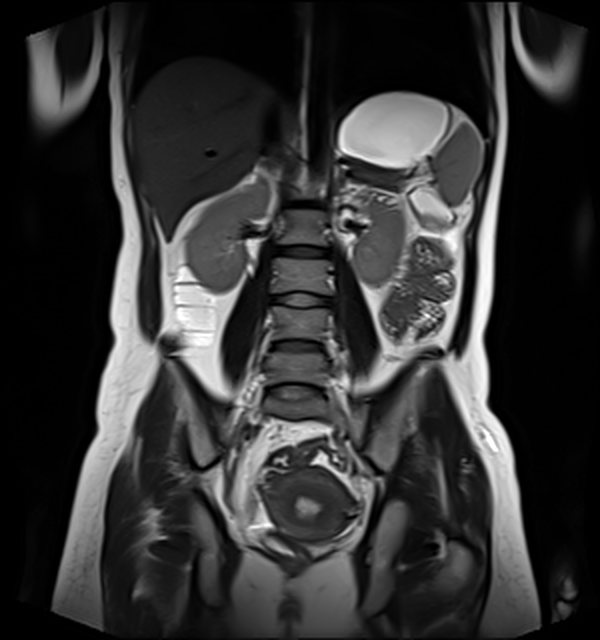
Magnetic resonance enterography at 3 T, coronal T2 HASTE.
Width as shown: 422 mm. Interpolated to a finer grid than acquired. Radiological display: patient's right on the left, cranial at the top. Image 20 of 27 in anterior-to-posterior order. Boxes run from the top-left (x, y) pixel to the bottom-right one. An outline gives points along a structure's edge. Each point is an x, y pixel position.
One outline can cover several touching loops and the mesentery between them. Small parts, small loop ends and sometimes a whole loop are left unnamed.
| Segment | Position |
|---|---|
| stomach | box (334, 90) to (451, 171) |
| small intestine (jejunum and ileum) | box (378, 236) to (455, 345) |
| ascending colon | box (170, 264) to (217, 347) |
| transverse colon | outline 454,226 461,230 463,243 461,249 452,255 450,246 444,241 444,238 454,229 |
| descending colon | box (406, 178) to (457, 237); outline 444,310 447,314 447,317 445,318 447,323 444,323 437,333 432,333 431,335 424,337 421,341 414,341 414,334 425,332 432,324 435,324 440,318 443,318 |
| sigmoid colon | outline 318,436 325,436 327,445 340,460 345,460 343,471 336,469 321,451 309,463 294,465 298,457 296,444 |
| rectum | outline 266,532 279,532 286,540 303,548 309,557 303,561 288,561 281,555 272,553 260,541; box (268, 446) to (297, 467) |